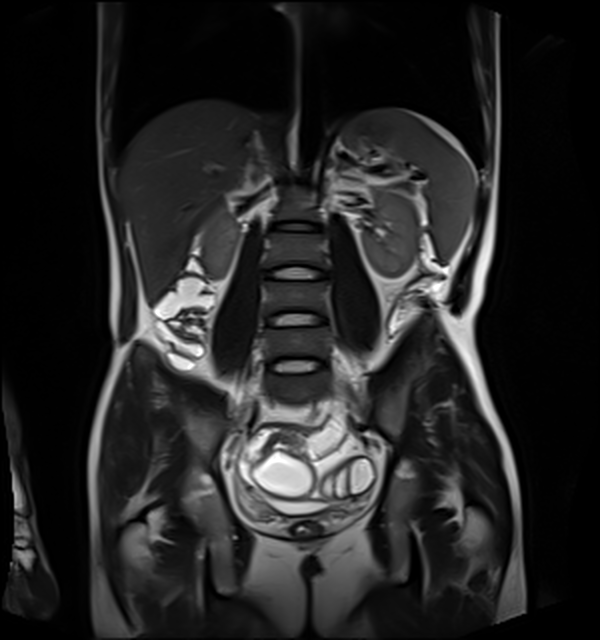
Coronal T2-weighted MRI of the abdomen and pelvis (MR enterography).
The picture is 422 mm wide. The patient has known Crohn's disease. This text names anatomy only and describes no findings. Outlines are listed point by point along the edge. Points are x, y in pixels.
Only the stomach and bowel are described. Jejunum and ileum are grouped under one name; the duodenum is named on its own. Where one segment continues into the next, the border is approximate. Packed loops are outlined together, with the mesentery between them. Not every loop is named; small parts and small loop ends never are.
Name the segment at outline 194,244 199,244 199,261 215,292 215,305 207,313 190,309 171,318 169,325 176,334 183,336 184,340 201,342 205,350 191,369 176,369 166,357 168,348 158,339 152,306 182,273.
Ascending colon.
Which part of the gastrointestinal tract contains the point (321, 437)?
Small bowel.
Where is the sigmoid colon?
Outline 272,450 295,450 311,462 317,483 309,495 301,499 280,499 256,485 248,468 252,462 263,460 264,454; outline 350,456 367,456 373,460 377,472 373,487 359,497 324,497 320,493 320,484 326,472.
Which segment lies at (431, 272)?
Descending colon.
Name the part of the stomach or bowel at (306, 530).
Rectum.
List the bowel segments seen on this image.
This slice shows the small bowel, the ascending colon on the right side, the descending colon on the left side, the sigmoid colon on both sides and the rectum.